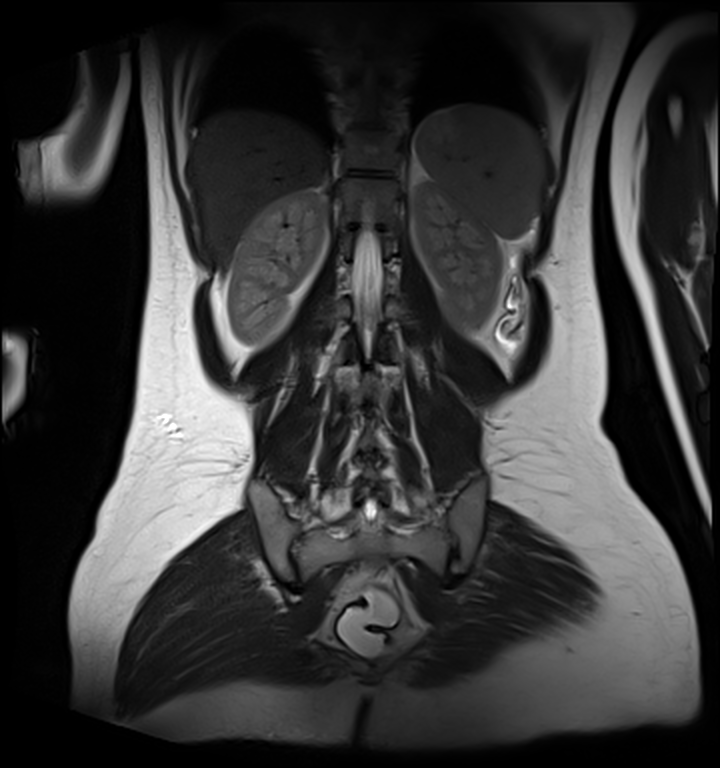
MR enterography, coronal T2-weighted HASTE.
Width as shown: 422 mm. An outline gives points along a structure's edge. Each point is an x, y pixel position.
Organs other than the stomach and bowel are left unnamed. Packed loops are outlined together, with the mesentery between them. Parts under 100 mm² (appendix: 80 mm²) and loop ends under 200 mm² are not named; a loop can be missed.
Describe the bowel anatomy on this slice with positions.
The descending colon is seen at outline 512,252 519,256 519,277 523,282 523,331 519,345 513,351 504,351 496,345 492,328 504,311 502,302 510,279 508,256.
The rectum occupies outline 382,586 399,598 403,617 389,632 389,651 377,659 362,659 336,639 334,618 348,602 358,596 373,596.